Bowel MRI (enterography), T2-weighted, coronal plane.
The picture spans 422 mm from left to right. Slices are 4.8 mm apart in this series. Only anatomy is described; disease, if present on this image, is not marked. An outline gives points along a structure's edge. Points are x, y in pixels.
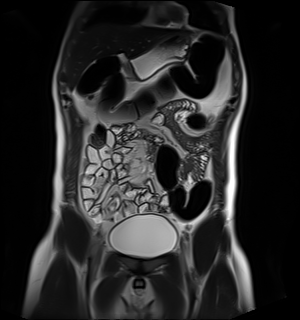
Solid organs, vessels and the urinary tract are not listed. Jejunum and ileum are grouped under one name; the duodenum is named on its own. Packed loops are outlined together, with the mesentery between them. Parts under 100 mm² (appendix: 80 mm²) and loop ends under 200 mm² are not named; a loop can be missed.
The slice passes through the stomach, the small intestine on both sides of the midline, the ascending colon on the patient's right, the transverse colon on both sides of the midline and the sigmoid colon.
The stomach is seen at outline 170,34 179,34 190,38 188,52 184,61 182,63 167,66 145,80 137,80 130,68 130,59 139,56 144,51 148,50 157,42.
Small intestine, 2 separate parts: outline 100,121 102,125 112,127 114,125 127,124 133,121 137,124 138,127 150,129 174,146 165,141 154,152 152,162 149,162 144,142 140,139 133,138 123,142 127,145 131,145 133,148 120,157 122,162 129,163 130,165 130,173 127,175 132,185 144,188 147,179 152,179 155,191 159,195 165,193 168,196 170,205 170,211 168,213 139,213 131,215 118,222 113,222 111,219 106,218 98,223 95,223 90,219 82,200 81,180 82,172 87,162 85,153 87,136 91,133 94,127, not counting the area inside outline 107,176 108,176 108,179 101,185 101,192 98,196 98,190 95,187 93,187 93,185 97,179 105,178 and outline 114,185 117,185 117,188 120,191 123,190 124,195 127,198 133,198 131,200 125,200 121,197 119,193 116,191 115,193 107,202 105,206 103,207 101,205 102,200 108,194 111,188; outline 172,101 196,102 198,105 197,110 187,115 184,120 192,129 203,131 207,129 208,132 209,146 207,150 209,158 203,176 197,181 191,180 190,169 186,173 184,180 181,182 177,172 178,159 179,156 183,156 190,151 181,150 178,147 179,143 174,140 170,130 165,125 158,122 153,123 151,121 151,117 158,109 157,107 165,105.
The ascending colon occupies outline 98,59 100,70 105,80 101,87 98,100 93,105 91,105 80,97 80,95 77,92 77,86 86,69.
Transverse colon: outline 207,33 223,38 225,43 225,58 222,67 218,72 218,81 214,92 207,99 198,101 177,91 170,101 157,106 150,114 136,121 133,120 127,123 114,124 112,126 104,125 100,120 99,121 96,115 96,110 102,95 103,85 106,80 100,67 99,59 106,58 108,56 118,56 121,64 121,74 125,84 122,99 124,101 136,94 143,85 154,82 164,70 167,71 174,65 181,64 187,67 190,72 191,69 186,57 189,52 190,43.
Sigmoid colon, 2 separate parts: outline 164,144 174,148 179,155 177,159 176,172 180,182 183,182 184,184 183,189 186,192 187,202 191,189 196,182 205,179 211,183 211,194 205,209 196,217 187,221 181,219 171,211 170,198 166,193 167,192 162,188 152,168 153,157 157,149; outline 195,112 203,114 206,118 206,129 195,129 187,124 185,120 187,116 193,114.